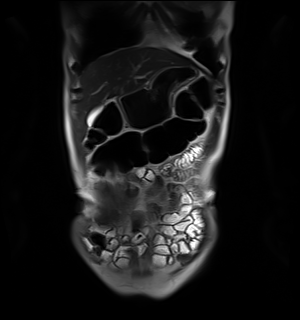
Magnetic resonance enterography at 3 T, coronal T2 HASTE.
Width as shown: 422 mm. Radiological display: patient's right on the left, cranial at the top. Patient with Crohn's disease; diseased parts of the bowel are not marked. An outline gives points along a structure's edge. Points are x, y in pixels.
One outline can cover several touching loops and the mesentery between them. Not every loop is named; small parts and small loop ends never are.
This slice shows the stomach on both sides of the midline, the small intestine on both sides of the midline and the transverse colon on both sides of the midline.
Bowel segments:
- Stomach: outline (190, 62) (193, 62) (197, 65) (198, 73) (191, 81) (173, 93) (171, 98) (171, 115) (163, 121) (143, 129) (126, 127) (127, 123) (118, 104) (119, 98) (139, 86) (147, 85) (161, 69) (172, 65) (184, 65)
- Small intestine: outline (196, 143) (202, 145) (203, 151) (202, 154) (196, 159) (196, 164) (191, 165) (195, 172) (189, 178) (193, 180) (193, 183) (199, 192) (199, 195) (195, 198) (193, 204) (202, 208) (205, 228) (203, 238) (194, 250) (189, 254) (175, 255) (174, 262) (172, 264) (168, 264) (162, 267) (153, 265) (148, 254) (142, 256) (135, 255) (131, 258) (129, 264) (124, 268) (119, 268) (108, 260) (100, 260) (93, 253) (90, 253) (86, 250) (82, 238) (87, 228) (96, 221) (96, 218) (99, 215) (99, 202) (102, 193) (97, 188) (97, 183) (108, 182) (113, 185) (114, 183) (117, 182) (120, 185) (123, 185) (127, 181) (124, 177) (125, 174) (134, 173) (138, 168) (142, 167) (151, 169) (156, 174) (158, 174) (159, 167) (161, 165) (171, 161) (191, 145), excluding the area inside outline (163, 177) (171, 178) (175, 182) (185, 182) (183, 184) (179, 182) (168, 182) (166, 184) (166, 190) (168, 193) (168, 204) (165, 207) (154, 202) (149, 202) (146, 205) (147, 210) (144, 214) (140, 209) (133, 211) (136, 206) (136, 195) (138, 193) (139, 189) (136, 186) (133, 189) (133, 185) (129, 181) (136, 181) (141, 185) (144, 184) (145, 182) (150, 183) (151, 186) (146, 191) (146, 193) (149, 196) (151, 196) (162, 188) (164, 184) and outline (129, 217) (130, 217) (131, 221) (130, 234) (126, 233) (125, 228) (123, 226) (124, 223)
- Transverse colon: outline (201, 76) (205, 76) (214, 82) (214, 101) (210, 108) (203, 111) (206, 128) (201, 134) (191, 141) (182, 151) (170, 155) (161, 162) (149, 162) (142, 166) (135, 166) (126, 172) (109, 168) (103, 175) (98, 175) (96, 173) (97, 167) (92, 161) (96, 149) (89, 148) (85, 144) (85, 142) (89, 139) (89, 131) (94, 128) (92, 124) (95, 117) (106, 104) (113, 102) (118, 108) (123, 124) (119, 135) (127, 131) (137, 131) (142, 133) (174, 117) (174, 101) (177, 93) (185, 89), excluding the area inside outline (109, 136) (116, 136) (115, 137) (114, 137) (112, 139) (110, 139) (109, 140) (106, 141)